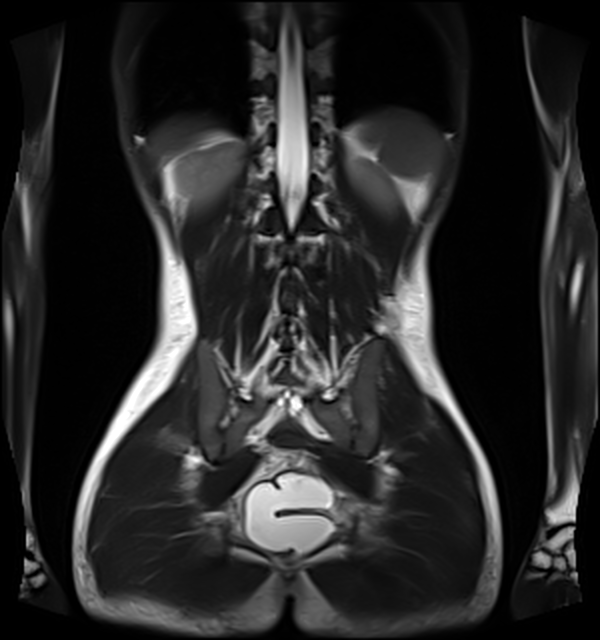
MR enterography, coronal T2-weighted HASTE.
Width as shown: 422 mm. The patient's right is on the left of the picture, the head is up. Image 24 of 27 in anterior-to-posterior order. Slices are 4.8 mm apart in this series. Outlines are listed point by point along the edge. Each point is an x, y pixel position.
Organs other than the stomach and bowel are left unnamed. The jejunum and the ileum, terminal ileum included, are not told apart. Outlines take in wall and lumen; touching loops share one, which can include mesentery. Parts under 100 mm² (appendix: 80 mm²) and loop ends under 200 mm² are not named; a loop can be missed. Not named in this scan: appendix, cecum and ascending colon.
Seen on this image: the rectum.
Stomach and bowel:
- Rectum: outline 288,468 295,468 308,478 325,478 335,492 329,515 335,520 337,531 331,543 301,559 262,551 242,533 244,492 254,482 271,478